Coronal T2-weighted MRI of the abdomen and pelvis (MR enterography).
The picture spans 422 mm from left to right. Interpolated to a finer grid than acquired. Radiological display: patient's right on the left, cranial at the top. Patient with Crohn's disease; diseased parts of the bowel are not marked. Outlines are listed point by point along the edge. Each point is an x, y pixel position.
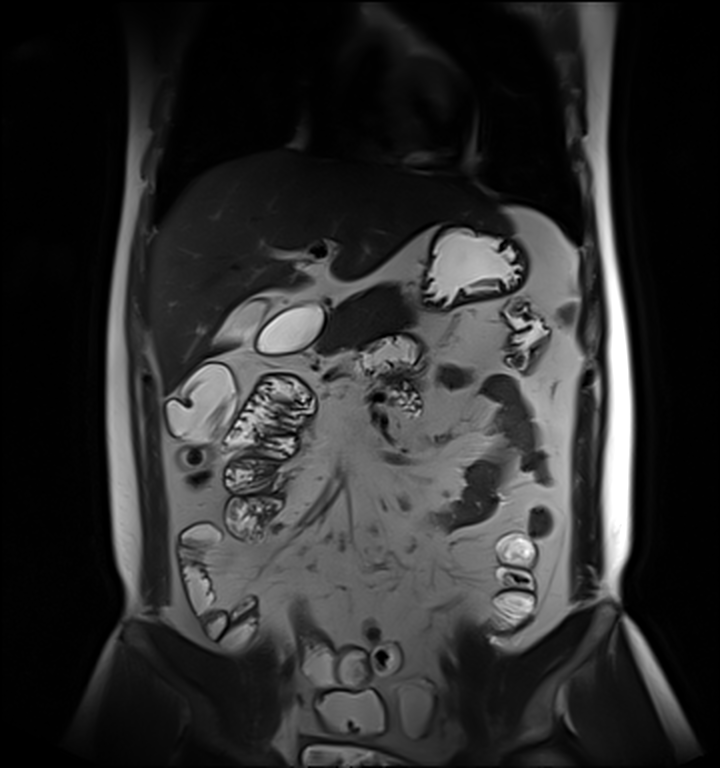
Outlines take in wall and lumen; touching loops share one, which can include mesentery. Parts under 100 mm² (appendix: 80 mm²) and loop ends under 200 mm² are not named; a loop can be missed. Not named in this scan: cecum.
This slice shows the stomach on both sides, the duodenum, the small intestine (jejunum and ileum) on both sides, the ascending colon on the right side, the descending colon on the left side and the sigmoid colon.
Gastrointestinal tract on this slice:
- Stomach: outline 306,300 319,302 327,312 321,335 309,347 291,355 258,355 252,347 258,328 278,310; outline 446,224 469,224 517,238 531,260 525,285 509,295 464,303 449,311 422,307 420,280 428,244 434,232
- Duodenum: outline 396,334 417,338 425,350 423,359 417,363 396,361 381,371 364,369 362,358 370,346 385,344
- Small intestine (jejunum and ileum): outline 264,372 299,374 313,388 319,411 301,432 299,453 283,466 289,472 285,507 263,528 263,535 240,541 224,529 221,541 203,556 218,608 229,610 248,594 259,598 259,631 255,639 239,653 224,653 204,635 186,603 176,540 182,528 198,520 209,520 224,529 222,508 228,492 222,485 226,454 220,449 220,440; outline 298,602 305,606 313,625 338,648 348,644 365,648 368,644 362,626 366,620 373,620 384,640 395,640 403,648 403,667 395,675 376,677 359,689 312,685 300,671 300,652 290,619 290,610; outline 422,360 425,360 425,369 417,378 423,400 419,417 408,417 395,407 370,399 366,387 368,380 396,362 417,364; outline 490,374 513,376 533,408 541,447 549,454 553,485 540,487 514,467 499,488 501,503 489,519 446,533 438,527 434,514 460,495 464,468 500,441 486,431 496,404 478,391; outline 442,364 455,364 469,370 471,383 459,389 440,385 436,381 436,370; outline 538,504 551,510 553,529 547,537 535,540 539,559 533,570 537,582 537,597 531,610 533,615 524,615 517,625 496,631 494,624 488,623 494,617 492,596 500,589 494,577 494,542 510,530 525,532 528,512
- Ascending colon: outline 208,360 229,364 239,386 239,405 223,435 209,444 213,452 209,481 201,489 190,489 174,457 182,442 168,435 162,406
- Descending colon: outline 524,616 537,616 537,621 528,623 519,635 509,639 494,637 484,629 486,624 493,624 495,631 501,632 504,628 517,626; outline 520,298 527,300 551,328 551,339 531,375 522,375 502,361 504,340 510,330 500,312
- Sigmoid colon: outline 328,688 343,688 358,694 366,688 375,688 387,704 383,733 362,735 326,731 314,715 312,700 316,692; outline 412,678 427,680 437,696 429,727 415,741 404,737 400,729 398,697 400,686